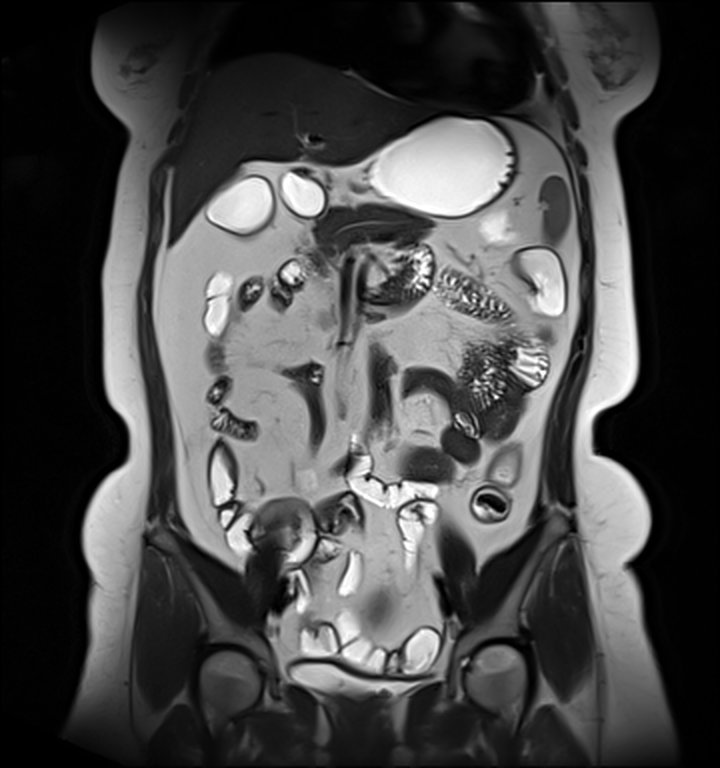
Bowel MRI (enterography), T2-weighted, coronal plane.
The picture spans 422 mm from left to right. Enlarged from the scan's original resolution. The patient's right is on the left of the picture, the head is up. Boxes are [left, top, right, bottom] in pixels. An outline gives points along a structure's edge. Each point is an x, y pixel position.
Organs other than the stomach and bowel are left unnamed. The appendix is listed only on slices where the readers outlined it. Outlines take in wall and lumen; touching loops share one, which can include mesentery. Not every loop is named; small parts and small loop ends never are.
The slice passes through the stomach, the duodenum on both sides of the midline, the small intestine (jejunum and ileum) on both sides of the midline, the transverse colon on the patient's right, the descending colon on the patient's left and the sigmoid colon.
The stomach lies at box [364, 114, 519, 219].
Duodenum, 2 separate parts: box [278, 166, 327, 219]; outline 420,242 425,242 435,254 435,275 415,307 404,309 395,319 390,319 378,306 401,306 404,298 382,291 380,286 394,273 390,269 392,262 403,264 408,259 407,255 400,257 398,250.
Small intestine (jejunum and ileum), 8 separate parts: outline 214,338 223,340 229,364 231,389 225,398 225,407 240,418 249,418 261,426 261,437 255,443 238,441 231,435 212,431 208,425 208,418 216,413 216,408 206,401 212,378 202,350; outline 216,436 227,442 239,466 233,497 243,502 242,512 257,508 272,496 301,496 315,510 319,525 341,540 343,553 337,559 303,568 313,586 313,605 303,615 294,611 286,582 278,575 278,562 286,555 294,535 293,523 282,523 268,533 261,549 249,559 236,559 224,541 218,508 212,505 208,485 210,446; outline 300,254 307,254 319,264 319,275 301,291 295,292 293,303 287,309 276,313 267,291 249,309 238,309 236,290 244,280 250,276 263,276 269,286 274,272 288,258; outline 310,360 317,360 323,370 323,443 319,449 310,447 308,400 284,373 286,368 301,368; box [298, 620, 341, 659]; box [336, 548, 363, 595]; outline 520,334 541,336 549,352 549,375 535,391 527,392 523,417 507,439 494,443 482,437 481,465 458,465 455,477 439,486 445,513 427,526 427,539 419,548 419,571 408,573 394,521 396,510 360,501 342,479 342,472 354,457 348,447 350,434 361,434 363,443 375,456 371,472 374,476 386,484 401,480 402,462 408,452 418,444 437,448 440,430 450,423 450,410 435,393 426,391 407,399 402,395 406,368 410,364 433,366 447,370 455,380 470,342; outline 444,264 489,288 517,312 517,317 511,323 480,323 458,313 434,289 436,274.
The transverse colon lies in 2 separate regions: box [202, 270, 235, 337]; box [204, 174, 275, 237].
The descending colon lies in 3 separate regions: box [476, 210, 515, 243]; box [482, 442, 521, 487]; box [508, 244, 567, 321].
The sigmoid colon lies in 3 separate regions: box [316, 490, 363, 533]; outline 342,610 353,610 361,616 361,633 376,646 397,650 416,628 433,626 443,638 443,651 427,671 409,677 354,671 340,653 342,634 336,625 336,614; box [470, 482, 513, 523].